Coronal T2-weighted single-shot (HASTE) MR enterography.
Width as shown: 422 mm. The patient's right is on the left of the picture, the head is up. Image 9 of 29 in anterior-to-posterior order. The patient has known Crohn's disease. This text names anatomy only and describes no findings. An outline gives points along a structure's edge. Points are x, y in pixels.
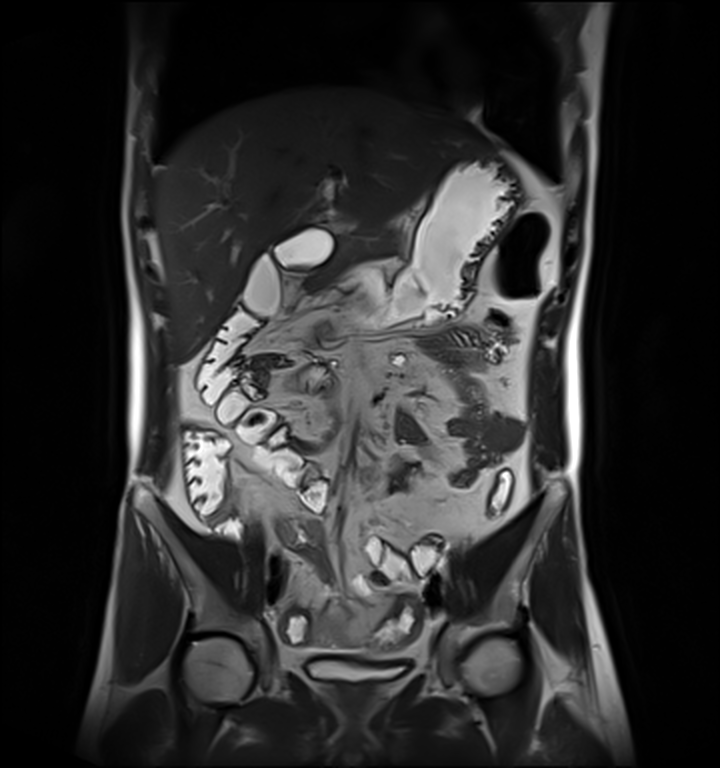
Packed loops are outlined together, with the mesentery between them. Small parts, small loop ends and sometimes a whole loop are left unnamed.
The slice passes through the stomach on both sides, the small intestine on both sides, the cecum on the right side, the ascending colon on the right side, the transverse colon on both sides, the descending colon on the left side and the sigmoid colon on the left side.
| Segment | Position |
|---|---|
| stomach | outline 308,224 323,226 335,236 337,249 333,257 325,265 307,273 282,269 274,263 272,246; outline 474,156 503,158 517,172 525,199 483,258 475,295 465,311 427,327 394,327 381,333 352,327 328,292 352,264 362,260 379,260 388,276 401,268 410,253 412,230 434,184 450,164 |
| small intestine | outline 260,352 281,352 295,362 271,376 263,405 277,410 289,422 296,438 317,446 305,457 317,462 331,480 333,491 323,515 310,513 293,489 267,469 256,467 250,448 214,417 214,406 236,377 238,358; outline 282,518 321,520 325,549 335,572 335,581 331,585 326,585 318,577 309,561 280,543 276,522; outline 292,606 301,606 311,614 313,635 321,641 294,647 280,637 280,620; outline 312,356 335,362 333,385 315,395 290,391 286,380; outline 400,592 413,592 423,606 421,629 407,645 391,651 372,651 324,641 326,628 322,623 322,610 326,600 339,598 347,606 351,619 343,635 348,644 357,646 368,639 376,624 392,609 394,598; outline 428,532 437,532 449,542 445,565 439,571 417,585 380,587 367,601 358,601 350,595 350,578 372,571 362,551 362,544 370,534 381,536 394,548 405,552; outline 398,408 407,410 419,422 429,438 425,445 416,447 396,441 394,416; outline 448,324 477,326 481,330 483,359 489,367 473,375 483,384 492,410 525,422 521,445 501,463 482,469 469,489 456,489 448,483 448,476 464,467 466,452 457,437 446,433 446,422 464,406 444,366 418,347 418,336 433,334 |
| cecum | outline 232,508 237,510 243,522 239,539 224,537 210,529 |
| ascending colon | outline 184,422 209,426 231,442 229,485 225,491 235,507 213,527 202,525 194,517 184,493 180,463 180,426 |
| transverse colon | outline 262,252 271,254 273,263 281,270 279,311 245,344 235,362 231,385 213,407 208,407 194,389 196,366 220,322 240,299 250,266; outline 490,308 499,308 511,318 515,334 513,351 499,365 486,363 484,340 480,335 482,320; outline 528,210 547,216 551,226 549,241 539,258 541,289 531,299 504,299 498,295 492,277 496,242 512,218 |
| descending colon | outline 502,468 511,468 515,474 513,499 501,515 488,517 484,513 484,502 496,472 |
| sigmoid colon | outline 394,454 403,456 408,462 419,458 425,464 423,473 409,478 409,493 398,491 390,495 384,489 388,481 388,460 |